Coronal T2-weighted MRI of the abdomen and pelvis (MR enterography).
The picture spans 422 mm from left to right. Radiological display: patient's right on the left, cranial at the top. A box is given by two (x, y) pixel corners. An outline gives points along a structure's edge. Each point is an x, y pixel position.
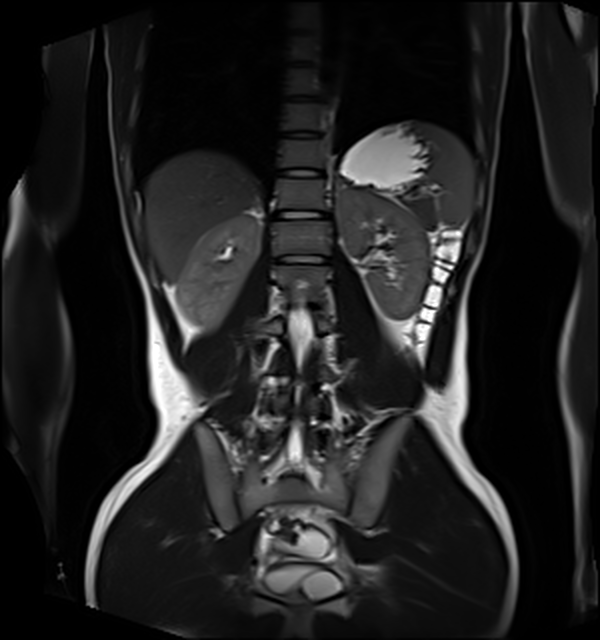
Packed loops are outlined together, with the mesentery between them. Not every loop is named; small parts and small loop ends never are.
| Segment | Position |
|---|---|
| stomach | box (336, 122)-(431, 193) |
| small intestine | outline (268, 552) (277, 552) (281, 561) (271, 567) (264, 565) (262, 556) |
| descending colon | outline (446, 226) (463, 230) (463, 251) (445, 286) (441, 307) (425, 345) (421, 349) (410, 349) (404, 345) (404, 328) (416, 319) (428, 286) (432, 283) (432, 236) |
| sigmoid colon | outline (280, 516) (307, 520) (309, 527) (295, 541) (268, 533) (266, 524); outline (332, 546) (337, 546) (339, 548) (339, 559) (333, 565) (328, 565) (325, 561) (320, 561) (319, 559) (282, 561) (282, 558) (280, 557) (280, 554) (289, 554) (290, 556) (299, 556) (300, 558) (327, 558) (332, 553) |
| rectum | box (262, 560)-(345, 605); outline (310, 524) (315, 524) (329, 536) (331, 553) (327, 557) (300, 557) (279, 551) (266, 553) (266, 542) (274, 534) (278, 538) (295, 542) |